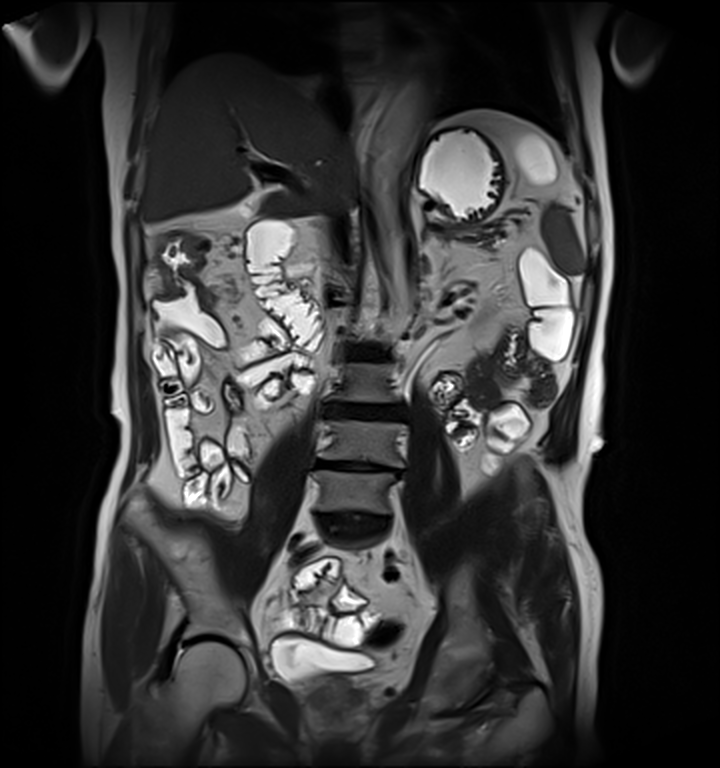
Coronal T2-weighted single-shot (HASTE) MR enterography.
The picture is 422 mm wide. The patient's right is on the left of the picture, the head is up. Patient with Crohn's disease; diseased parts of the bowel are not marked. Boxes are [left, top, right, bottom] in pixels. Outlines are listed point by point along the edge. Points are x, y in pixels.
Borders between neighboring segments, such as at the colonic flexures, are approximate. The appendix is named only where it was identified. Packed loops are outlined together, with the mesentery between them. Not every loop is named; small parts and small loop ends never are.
The stomach is seen at box [416, 126, 505, 223].
Duodenum: outline 260,218 277,218 297,226 297,243 285,258 283,269 288,278 293,278 294,286 299,284 301,291 317,302 325,335 313,353 300,351 288,330 275,315 264,313 252,295 250,274 244,269 244,230 252,220.
Small intestine (jejunum and ileum), 3 separate parts: outline 266,314 275,316 287,330 290,352 317,362 311,370 315,387 311,393 296,391 277,409 262,409 252,401 259,383 246,389 247,405 239,414 239,423 253,440 251,455 243,462 251,483 242,485 234,479 233,495 225,503 186,509 182,505 186,484 174,471 166,443 164,398 158,391 158,370 150,359 152,342 185,332 197,344 203,367 195,389 215,402 211,413 200,415 194,411 189,418 197,452 204,434 221,440 222,432 228,429 230,410 222,403 220,382 228,374 238,377 242,370 236,365 236,354 262,337 254,324; outline 314,558 339,560 339,577 337,581 326,581 322,575 311,593 297,594 300,606 323,606 334,618 360,612 383,612 383,619 371,626 363,643 357,647 342,647 299,629 276,629 266,617 266,598 273,594 281,600 281,609 285,610 286,588 292,587 294,574; outline 506,326 525,328 529,351 541,358 557,378 557,393 545,409 532,409 520,387 530,383 525,375 515,385 500,387 499,397 483,410 479,437 471,451 458,453 446,435 444,418 430,405 428,388 438,370 463,374 480,350 493,352.
Ascending colon: box [148, 230, 229, 351].
The transverse colon occupies box [190, 236, 211, 255].
The descending colon appears in 3 parts: box [478, 400, 533, 477]; box [514, 132, 559, 187]; box [516, 244, 577, 363].
The sigmoid colon appears in 2 parts: box [328, 582, 369, 617]; box [364, 618, 407, 651].